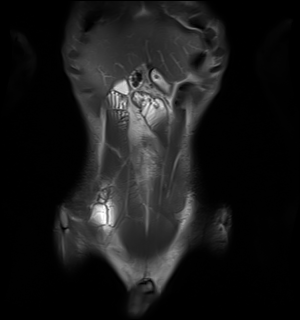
Magnetic resonance enterography at 3 T, coronal T2 HASTE.
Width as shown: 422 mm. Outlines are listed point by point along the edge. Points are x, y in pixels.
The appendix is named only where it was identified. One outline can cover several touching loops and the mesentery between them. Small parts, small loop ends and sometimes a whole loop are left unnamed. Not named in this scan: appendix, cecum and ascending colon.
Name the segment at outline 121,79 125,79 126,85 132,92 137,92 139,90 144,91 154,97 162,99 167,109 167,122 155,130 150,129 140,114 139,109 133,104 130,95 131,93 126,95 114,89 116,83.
Transverse colon.
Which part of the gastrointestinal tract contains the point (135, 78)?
Stomach.
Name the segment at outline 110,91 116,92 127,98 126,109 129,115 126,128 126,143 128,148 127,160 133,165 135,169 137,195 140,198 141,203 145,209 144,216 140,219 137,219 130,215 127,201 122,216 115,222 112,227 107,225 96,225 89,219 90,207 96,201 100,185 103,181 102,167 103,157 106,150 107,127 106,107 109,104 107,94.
Jejunum/ileum.
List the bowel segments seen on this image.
Seen on this image: the stomach, the jejunum/ileum and the transverse colon.